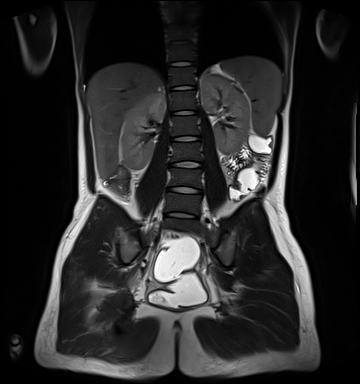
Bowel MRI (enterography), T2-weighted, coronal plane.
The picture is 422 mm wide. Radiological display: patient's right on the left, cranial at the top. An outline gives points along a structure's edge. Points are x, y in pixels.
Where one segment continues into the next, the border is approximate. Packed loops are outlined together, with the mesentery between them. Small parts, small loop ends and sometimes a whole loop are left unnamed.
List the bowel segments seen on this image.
The slice passes through the stomach to the left of the midline, the small bowel to the left of the midline, the ascending colon to the right of the midline, the descending colon to the left of the midline, the sigmoid colon and the rectum.
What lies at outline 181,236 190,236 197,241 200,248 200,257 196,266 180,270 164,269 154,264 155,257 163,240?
Sigmoid colon.
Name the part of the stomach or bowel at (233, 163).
Small bowel.
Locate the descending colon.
Outline 250,133 255,133 260,136 270,135 272,137 272,150 269,158 264,162 264,167 260,173 260,179 256,187 239,201 235,202 228,197 228,186 233,182 236,173 248,165 252,159 253,155 247,144 247,138.